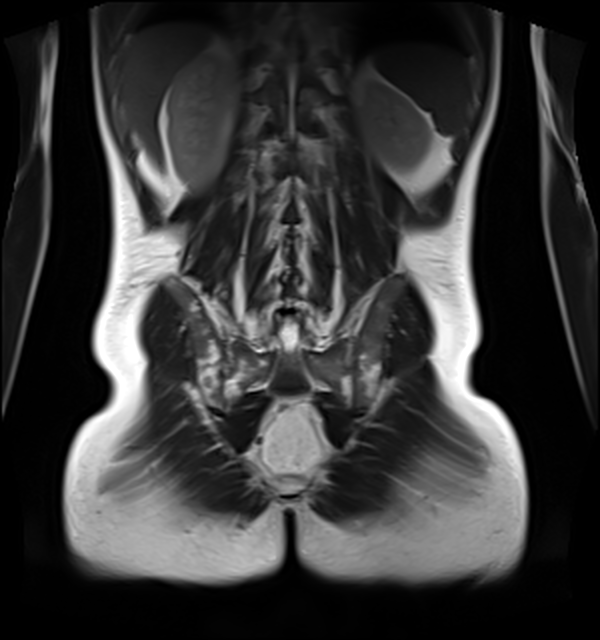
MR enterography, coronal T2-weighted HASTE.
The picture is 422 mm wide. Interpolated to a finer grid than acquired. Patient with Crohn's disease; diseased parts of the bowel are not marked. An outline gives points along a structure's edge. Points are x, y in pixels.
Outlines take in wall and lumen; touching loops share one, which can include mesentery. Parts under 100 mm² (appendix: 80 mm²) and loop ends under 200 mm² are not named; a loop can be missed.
This slice shows the rectum.
The rectum is seen at outline 288,402 301,404 306,412 313,414 323,445 315,471 301,483 284,485 272,479 270,472 262,467 262,428 272,414.